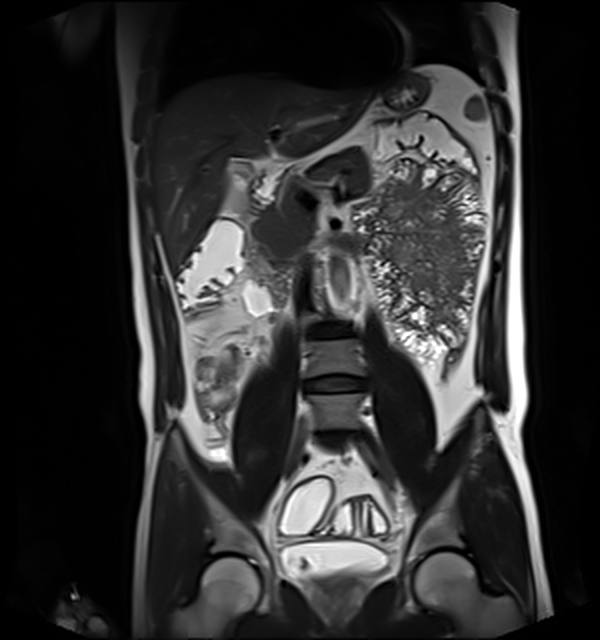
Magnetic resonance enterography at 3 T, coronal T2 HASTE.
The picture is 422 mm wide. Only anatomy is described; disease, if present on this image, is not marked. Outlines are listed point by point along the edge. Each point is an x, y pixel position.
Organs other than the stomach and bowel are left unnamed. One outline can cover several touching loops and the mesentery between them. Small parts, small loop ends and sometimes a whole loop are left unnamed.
This slice shows the stomach on the left side, the duodenum on both sides, the small intestine on both sides, the appendix on the right side, the cecum on the right side, the ascending colon on the right side, the transverse colon on the left side, the descending colon on the left side and the sigmoid colon.
Stomach: outline 402,72 417,72 431,84 427,101 413,111 394,111 384,103 386,84.
The duodenum appears in 3 parts: outline 274,160 299,163 283,176 275,207 267,215 260,217 252,213 246,192 252,178 259,176 262,168; outline 254,246 263,248 268,260 289,260 295,266 295,273 287,290 287,301 283,307 274,305 268,286 258,283 256,276 246,267 250,257 248,252; outline 372,196 381,198 383,205 377,213 369,216 367,223 371,228 371,239 367,245 360,247 352,237 354,226 348,217 348,210 352,204 363,202.
Small intestine, 3 separate parts: outline 226,344 235,344 241,352 241,371 235,381 230,379 228,366 220,353; outline 248,280 269,290 271,305 277,311 257,317 246,313 242,286; outline 402,158 435,162 450,172 465,174 479,192 487,218 467,345 465,349 450,347 435,363 416,361 396,341 394,330 384,319 370,277 370,264 376,256 364,253 364,246 372,239 368,220 384,205 384,198 372,192 390,177 390,168.
The appendix occupies outline 222,420 229,430 229,441 221,447 208,449 204,445 204,440 222,437 222,434 216,429 216,424.
Cecum: outline 202,356 215,356 221,360 235,388 235,403 217,423 204,423 194,403 194,386 198,383 194,364.
The ascending colon is seen at outline 218,216 233,218 245,228 245,265 229,285 219,290 223,296 223,305 219,309 197,321 186,321 178,305 174,276 198,249 208,226.
The transverse colon lies at outline 416,110 433,112 455,130 449,145 431,157 422,155 417,149 406,149 385,163 374,161 372,152 376,145 376,130 372,122 407,116.
The descending colon appears in 2 parts: outline 456,132 473,148 479,168 479,181 457,167 432,161 436,152 441,152 450,145; outline 450,348 463,350 463,353 461,354 461,359 451,370 449,379 447,381 440,381 438,379 438,374 442,369 444,356 448,353.
The sigmoid colon is seen at outline 308,476 331,476 335,480 335,501 327,508 316,530 328,523 332,512 346,498 371,494 387,516 389,539 380,543 377,537 280,537 276,533 276,518 284,498.